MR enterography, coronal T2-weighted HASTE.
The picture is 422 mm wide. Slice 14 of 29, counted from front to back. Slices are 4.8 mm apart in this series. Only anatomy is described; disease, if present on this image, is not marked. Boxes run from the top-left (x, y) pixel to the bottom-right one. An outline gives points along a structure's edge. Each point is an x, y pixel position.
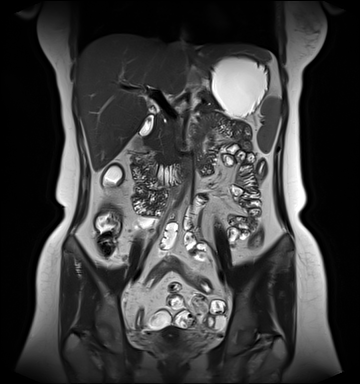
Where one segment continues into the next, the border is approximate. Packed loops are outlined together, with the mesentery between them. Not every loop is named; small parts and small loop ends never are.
The stomach occupies box (204, 53) to (270, 119).
The duodenum appears in 2 parts: outline 149,113 156,115 154,130 149,136 142,138 141,140 144,146 148,146 150,150 155,153 154,158 164,164 180,164 182,168 185,160 188,159 190,161 190,173 174,188 167,189 164,185 161,185 157,181 145,160 144,155 148,153 146,150 135,150 133,148 133,142 138,136 138,127 141,125 142,120; box (189, 122) to (206, 166).
The jejunum/ileum lies in 5 separate regions: outline 133,153 143,158 143,161 146,163 156,181 167,192 168,200 156,227 137,229 133,226 133,221 140,216 131,206 131,196 134,192 135,181 132,178 129,167 131,161 129,156; outline 171,281 182,285 178,292 187,305 193,295 197,293 204,295 209,302 211,299 223,300 227,306 223,313 227,317 225,328 217,332 204,324 194,323 186,329 174,326 168,326 160,330 149,329 146,321 159,308 164,307 174,315 178,312 165,304 166,296 169,293 167,291 167,284; box (159, 221) to (178, 250); outline 200,192 206,194 208,200 191,223 193,234 197,240 206,244 205,259 203,261 197,261 185,249 183,242 183,235 185,232 182,228 186,207; outline 212,111 223,113 230,119 242,120 248,123 252,129 251,145 256,157 252,165 254,177 257,180 257,189 261,194 261,214 255,218 257,224 246,239 234,240 234,247 230,245 225,234 225,230 230,225 227,221 227,216 229,213 233,213 246,217 248,213 233,200 227,191 210,189 208,184 214,183 230,187 231,184 236,180 237,170 240,165 236,162 231,166 224,165 220,159 220,152 213,167 213,173 201,176 196,171 196,167 205,163 209,146 206,140 207,134 203,129 200,120 205,113, minus the area inside outline 226,136 230,139 237,139 238,140 234,142 224,143 222,137.
The ascending colon lies at box (93, 202) to (123, 258).
The transverse colon lies in 2 separate regions: box (100, 162) to (125, 188); box (255, 157) to (267, 185).
Sigmoid colon, 3 separate parts: box (135, 306) to (144, 329); outline 165,255 177,257 190,269 205,276 213,284 213,292 205,294 199,291 188,285 174,271 168,272 156,285 151,289 147,289 142,283 144,278 148,271; outline 261,224 264,230 263,244 259,247 249,248 248,239 258,229.